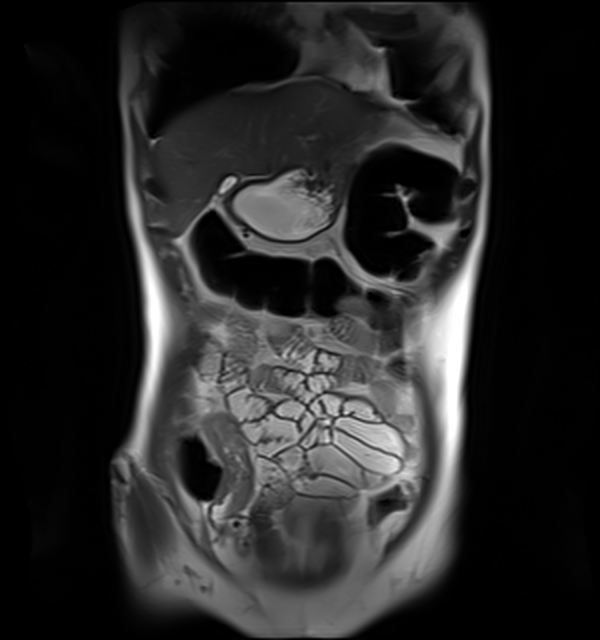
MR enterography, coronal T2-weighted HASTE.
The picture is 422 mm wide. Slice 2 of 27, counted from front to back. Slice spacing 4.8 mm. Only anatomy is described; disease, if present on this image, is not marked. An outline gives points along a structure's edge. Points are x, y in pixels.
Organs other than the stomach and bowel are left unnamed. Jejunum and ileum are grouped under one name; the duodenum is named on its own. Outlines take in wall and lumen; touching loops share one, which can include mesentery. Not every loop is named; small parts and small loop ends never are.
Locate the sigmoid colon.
Outline 398,480 403,488 403,495 409,502 407,509 394,511 379,522 377,529 370,529 368,496 385,492.
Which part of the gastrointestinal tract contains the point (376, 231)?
Transverse colon.
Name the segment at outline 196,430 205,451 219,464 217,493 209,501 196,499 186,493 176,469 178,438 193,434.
Cecum.
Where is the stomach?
Outline 392,126 401,126 407,133 403,137 396,133 361,148 345,176 343,203 335,223 309,241 268,241 254,235 245,225 240,227 226,213 224,198 240,182 248,178 269,178 294,166 305,166 308,170 319,168 360,138.
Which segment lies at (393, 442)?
Small intestine (jejunum and ileum).
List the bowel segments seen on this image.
Seen on this image: the stomach on both sides of the midline, the small intestine (jejunum and ileum) on both sides of the midline, the cecum on the patient's right, the transverse colon on both sides of the midline and the sigmoid colon on the patient's left.